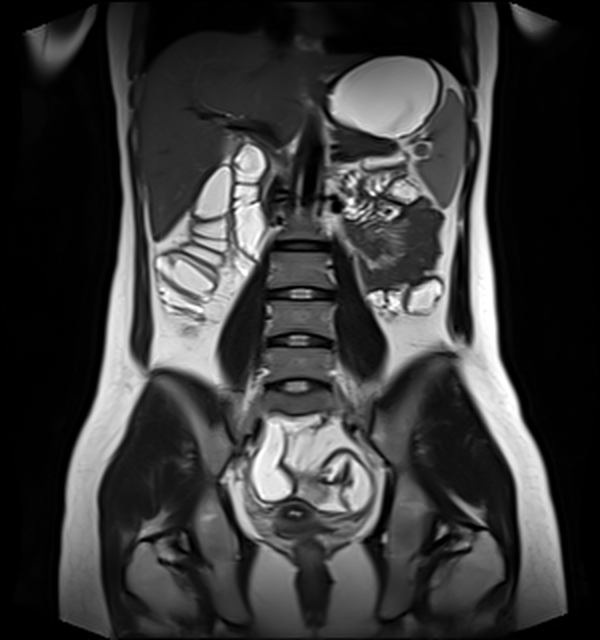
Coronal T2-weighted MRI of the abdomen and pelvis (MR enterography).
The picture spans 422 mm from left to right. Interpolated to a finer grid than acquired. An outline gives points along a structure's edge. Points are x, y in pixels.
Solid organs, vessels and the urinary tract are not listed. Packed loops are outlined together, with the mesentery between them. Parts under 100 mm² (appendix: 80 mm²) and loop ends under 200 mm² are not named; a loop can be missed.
This slice shows the stomach, the duodenum on the right side, the small intestine (jejunum and ileum) on the left side, the ascending colon on the right side, the descending colon on the left side and the sigmoid colon on both sides.
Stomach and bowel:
- Stomach: outline 380,54 415,54 427,58 441,76 437,107 423,127 401,139 380,139 336,125 326,117 322,107 322,98 336,76 358,62
- Duodenum: outline 244,142 255,142 265,152 269,164 261,190 261,205 267,225 273,228 273,235 263,248 259,261 236,249 236,230 232,227 230,196 234,176 230,160
- Small intestine (jejunum and ileum): outline 406,164 407,177 441,214 437,230 439,255 435,265 405,290 403,309 397,315 382,317 366,299 358,259 360,250 350,241 350,222 344,217 346,196 340,187 340,176 354,168 395,170
- Ascending colon: outline 218,164 227,164 233,176 227,218 231,245 225,265 219,270 217,287 203,304 207,317 201,323 192,323 164,311 156,289 154,258 188,237 186,218 192,202 208,174
- Descending colon: outline 400,148 409,154 409,161 403,167 395,169 362,169 360,167 360,162 366,156 393,154; outline 428,274 437,274 443,280 443,293 431,313 410,315 404,311 406,290
- Sigmoid colon: outline 272,420 281,422 287,430 285,461 292,470 301,468 317,474 328,454 338,448 353,450 373,476 371,501 359,511 348,511 340,503 339,485 330,485 329,497 323,501 306,501 299,487 281,503 260,501 254,493 256,486 250,479 250,462 256,455 264,426